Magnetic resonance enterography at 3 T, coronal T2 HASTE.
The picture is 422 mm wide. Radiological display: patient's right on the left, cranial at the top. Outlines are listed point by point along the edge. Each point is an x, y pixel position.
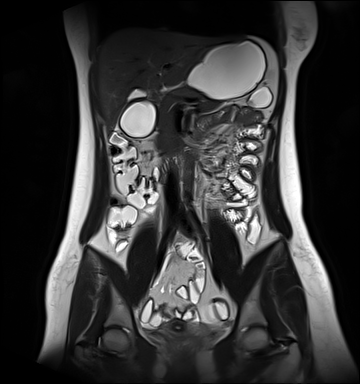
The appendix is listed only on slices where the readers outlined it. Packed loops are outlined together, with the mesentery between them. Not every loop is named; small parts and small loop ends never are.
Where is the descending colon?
Outline 256,207 258,209 259,223 261,225 260,237 259,239 246,239 245,237 249,228 249,221.
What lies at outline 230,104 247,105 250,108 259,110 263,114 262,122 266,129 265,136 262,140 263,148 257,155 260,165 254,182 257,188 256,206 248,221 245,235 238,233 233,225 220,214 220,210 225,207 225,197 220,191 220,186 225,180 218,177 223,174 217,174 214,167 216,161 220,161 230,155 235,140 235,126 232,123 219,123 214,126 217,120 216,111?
Small intestine.
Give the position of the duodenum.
Outline 185,147 188,147 191,150 182,156 183,159 181,166 179,168 171,167 167,171 165,180 162,182 159,181 158,165 162,158 168,155 179,154; outline 213,112 216,112 214,125 204,130 199,140 195,140 195,119 201,115.
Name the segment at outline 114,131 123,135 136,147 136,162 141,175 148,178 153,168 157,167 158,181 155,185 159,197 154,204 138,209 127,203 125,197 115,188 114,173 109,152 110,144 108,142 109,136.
Transverse colon.
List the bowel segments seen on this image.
The slice passes through the stomach on both sides, the duodenum, the small intestine on both sides, the cecum on the right side, the ascending colon on the right side, the transverse colon on both sides, the descending colon on the left side and the sigmoid colon.